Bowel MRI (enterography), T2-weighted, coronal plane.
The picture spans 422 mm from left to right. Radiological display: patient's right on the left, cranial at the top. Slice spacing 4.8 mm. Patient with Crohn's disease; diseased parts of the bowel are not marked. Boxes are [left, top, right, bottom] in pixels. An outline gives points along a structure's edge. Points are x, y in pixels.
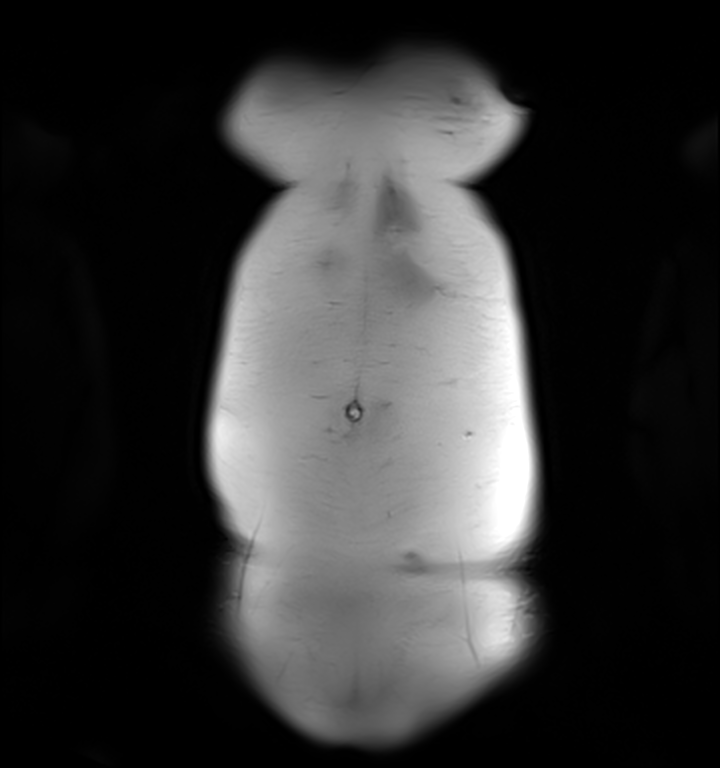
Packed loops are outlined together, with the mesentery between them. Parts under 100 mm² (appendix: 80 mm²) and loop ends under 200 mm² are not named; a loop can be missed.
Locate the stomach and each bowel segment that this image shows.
None of the segments from stomach to rectum is seen here.